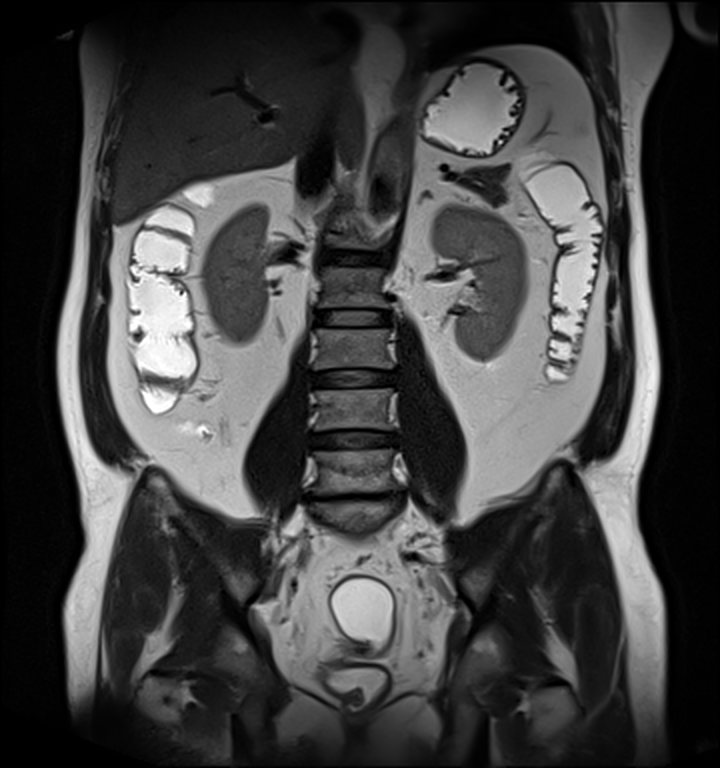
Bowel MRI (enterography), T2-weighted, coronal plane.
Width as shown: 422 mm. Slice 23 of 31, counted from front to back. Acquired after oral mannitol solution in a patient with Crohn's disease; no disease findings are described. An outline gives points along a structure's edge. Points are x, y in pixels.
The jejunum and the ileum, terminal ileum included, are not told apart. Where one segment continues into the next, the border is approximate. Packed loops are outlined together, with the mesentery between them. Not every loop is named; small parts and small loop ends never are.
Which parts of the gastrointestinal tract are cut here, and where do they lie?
Seen on this image: the stomach on the left side, the cecum on the right side, the ascending colon on the right side, the descending colon on the left side, the sigmoid colon and the rectum.
The stomach occupies outline (470, 58) (501, 58) (517, 74) (525, 90) (525, 117) (493, 157) (450, 155) (435, 145) (426, 145) (418, 135) (418, 114) (424, 104).
The cecum is seen at outline (138, 378) (175, 382) (187, 386) (187, 391) (173, 409) (163, 415) (152, 415) (140, 403).
The ascending colon lies at outline (200, 180) (211, 182) (215, 201) (195, 224) (193, 255) (187, 264) (187, 275) (183, 276) (193, 302) (195, 343) (201, 362) (195, 383) (188, 387) (175, 381) (136, 377) (128, 363) (128, 256) (138, 224) (150, 217) (154, 206) (170, 192).
The descending colon lies at outline (538, 148) (547, 148) (560, 160) (579, 168) (603, 218) (601, 269) (589, 296) (591, 311) (585, 328) (585, 351) (581, 369) (569, 385) (554, 385) (542, 371) (546, 340) (550, 337) (548, 290) (558, 246) (514, 171) (514, 162) (520, 156) (533, 154).
Sigmoid colon: outline (350, 574) (377, 576) (397, 596) (395, 627) (392, 625) (375, 639) (350, 639) (342, 633) (328, 607) (334, 582).
The rectum appears in 2 parts: outline (332, 660) (383, 664) (391, 672) (389, 693) (369, 711) (359, 715) (348, 713) (342, 700) (324, 691) (314, 679) (318, 664); outline (392, 626) (395, 637) (389, 642) (385, 653) (352, 657) (338, 647) (340, 640) (353, 640) (358, 644) (365, 644) (368, 640) (383, 636).